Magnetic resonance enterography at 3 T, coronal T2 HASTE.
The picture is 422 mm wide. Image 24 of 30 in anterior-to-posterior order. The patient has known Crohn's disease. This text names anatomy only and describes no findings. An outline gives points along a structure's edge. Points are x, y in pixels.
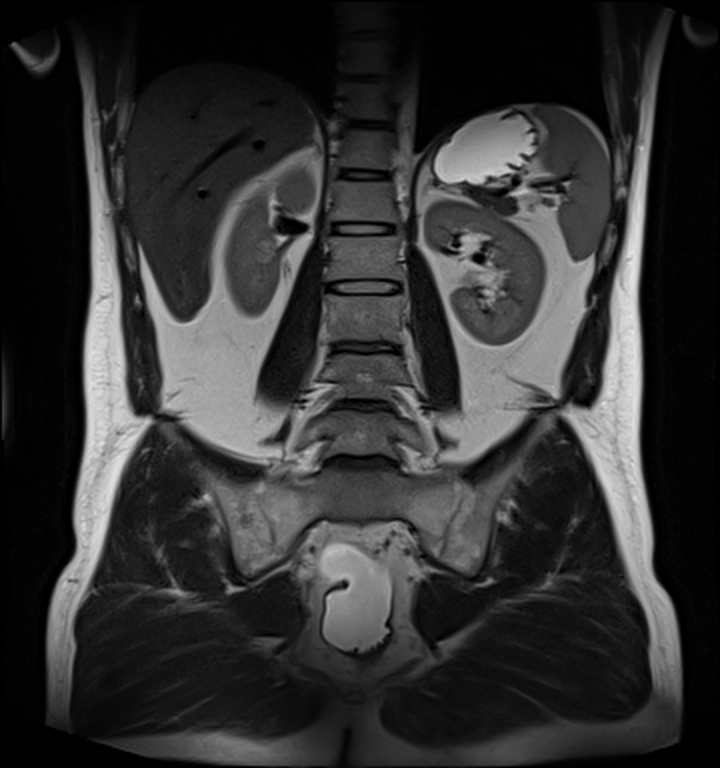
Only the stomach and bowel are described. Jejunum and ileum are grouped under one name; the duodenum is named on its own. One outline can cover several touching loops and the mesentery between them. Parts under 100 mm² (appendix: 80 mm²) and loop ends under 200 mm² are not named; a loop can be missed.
This slice shows the stomach on the left side, the sigmoid colon and the rectum.
The stomach lies at outline 488,110 525,112 539,128 541,145 537,155 527,169 499,181 485,185 440,183 430,169 434,152 462,122.
Sigmoid colon: outline 330,540 359,544 379,563 363,575 328,585 318,575 316,560 322,546.
The rectum occupies outline 380,562 395,582 393,637 375,659 360,661 322,641 322,596 330,586 363,576.